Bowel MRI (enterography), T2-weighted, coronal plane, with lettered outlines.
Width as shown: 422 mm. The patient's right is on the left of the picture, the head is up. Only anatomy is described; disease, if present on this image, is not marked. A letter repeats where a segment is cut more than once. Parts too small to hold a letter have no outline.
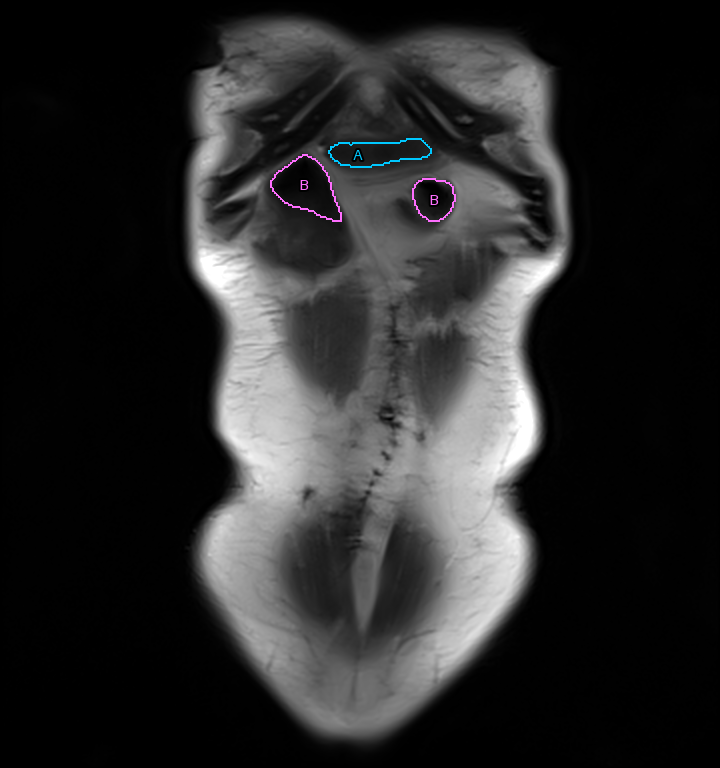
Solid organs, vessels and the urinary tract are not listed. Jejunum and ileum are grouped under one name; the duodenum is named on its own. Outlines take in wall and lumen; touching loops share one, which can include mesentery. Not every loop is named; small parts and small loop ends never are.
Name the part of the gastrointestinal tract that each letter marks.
A: stomach
B: transverse colon